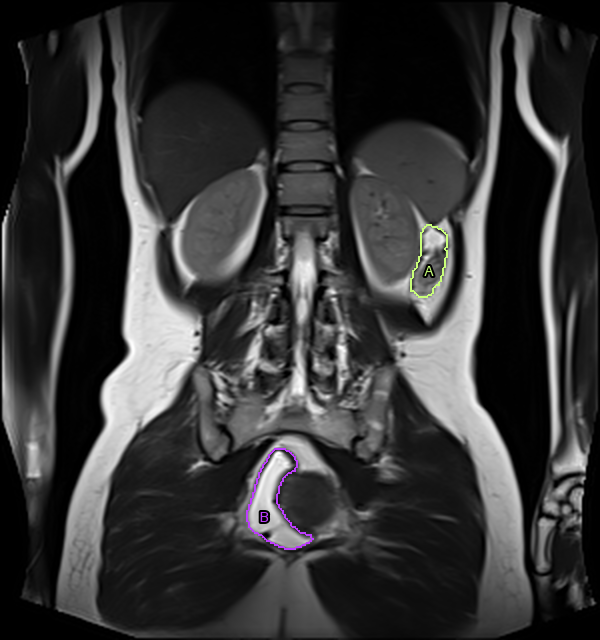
MR enterography, coronal T2-weighted HASTE, with lettered outlines.
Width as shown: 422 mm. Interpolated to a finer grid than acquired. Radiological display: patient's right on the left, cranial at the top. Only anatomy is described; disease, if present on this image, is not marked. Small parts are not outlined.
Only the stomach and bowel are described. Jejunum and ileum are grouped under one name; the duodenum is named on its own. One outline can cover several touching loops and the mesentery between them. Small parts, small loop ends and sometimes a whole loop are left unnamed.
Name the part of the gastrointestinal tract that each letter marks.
A: descending colon
B: rectum